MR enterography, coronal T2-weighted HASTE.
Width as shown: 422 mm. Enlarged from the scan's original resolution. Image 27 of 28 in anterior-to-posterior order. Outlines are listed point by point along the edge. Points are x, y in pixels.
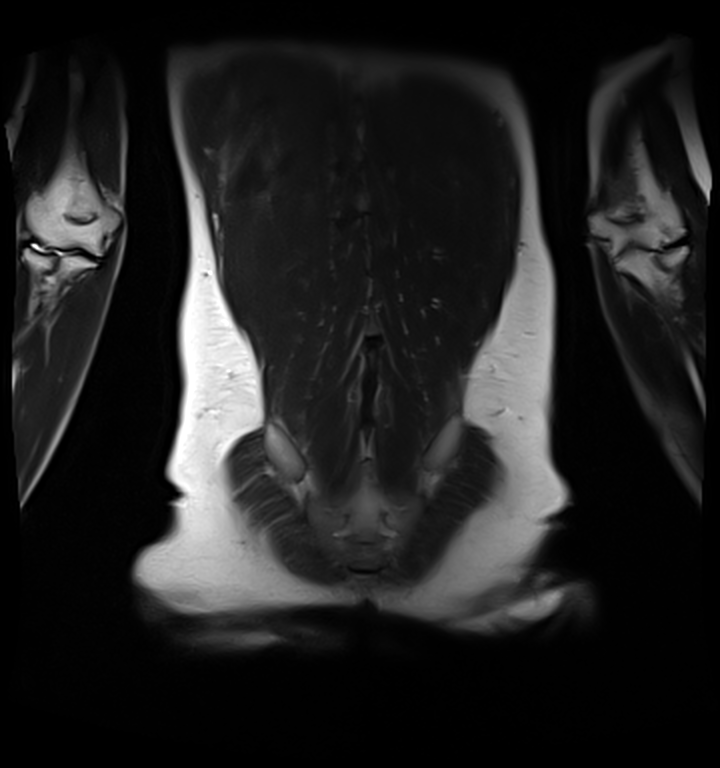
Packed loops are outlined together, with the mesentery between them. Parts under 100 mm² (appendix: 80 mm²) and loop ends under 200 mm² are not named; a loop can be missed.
No stomach, small bowel, colon or rectum is identified on this slice.